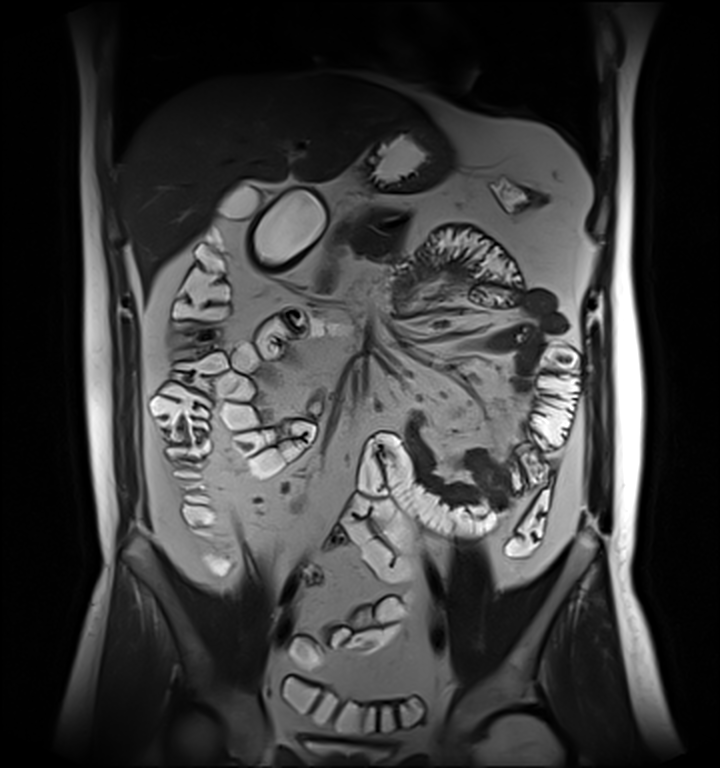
Coronal T2-weighted single-shot (HASTE) MR enterography.
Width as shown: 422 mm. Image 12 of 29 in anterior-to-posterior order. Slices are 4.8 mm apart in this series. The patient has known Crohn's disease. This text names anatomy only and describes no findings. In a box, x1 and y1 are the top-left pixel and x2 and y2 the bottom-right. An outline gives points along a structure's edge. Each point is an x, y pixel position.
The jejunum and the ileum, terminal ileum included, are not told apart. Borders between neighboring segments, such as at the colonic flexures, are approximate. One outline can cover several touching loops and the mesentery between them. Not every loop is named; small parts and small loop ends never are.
This slice shows the stomach on both sides of the midline, the duodenum, the small intestine (jejunum and ileum) on both sides of the midline, the cecum on the patient's right, the ascending colon on the patient's right, the transverse colon on both sides of the midline, the descending colon on the patient's left and the sigmoid colon on both sides of the midline.
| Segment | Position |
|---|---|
| stomach | box x1=244 y1=186 x2=329 y2=273; box x1=358 y1=124 x2=457 y2=195 |
| duodenum | outline 408,262 427,262 431,273 413,284 411,297 403,305 394,305 392,284 |
| small intestine (jejunum and ileum) | outline 284,308 307,312 323,324 325,333 292,341 291,355 269,364 271,377 257,378 259,405 271,412 274,422 303,416 306,402 316,392 323,394 325,405 313,445 277,475 256,479 218,417 212,382 230,369 228,350 249,340 266,316; outline 386,594 403,596 407,615 399,635 383,649 366,655 324,645 323,663 313,671 296,667 288,657 286,648 294,634 309,634 321,642 324,626 345,622 356,606 375,602; box x1=300 y1=562 x2=323 y2=587; outline 446,222 467,222 481,228 515,258 530,288 547,288 557,296 559,309 569,320 569,329 559,339 581,354 583,387 571,435 557,452 551,477 514,499 499,525 485,537 446,539 418,529 411,548 413,579 403,585 388,585 364,565 355,545 322,547 354,491 358,458 366,438 378,430 401,436 412,412 419,410 425,416 419,433 435,454 435,471 448,482 471,482 472,476 458,467 460,456 468,448 479,446 494,460 505,460 524,435 520,426 530,409 530,394 516,393 510,385 514,354 486,351 480,342 502,328 531,322 532,318 521,309 488,309 470,303 466,297 468,284 447,273 416,283 432,273 432,266 427,261 412,261 410,254 430,230 |
| cecum | box x1=202 y1=550 x2=235 y2=577 |
| ascending colon | outline 192,264 223,274 233,290 233,313 221,324 229,369 211,378 215,407 209,437 213,449 201,470 201,479 207,486 215,519 207,527 190,527 182,519 182,488 172,473 174,464 164,455 166,442 162,432 148,411 148,400 170,371 166,343 170,304 |
| transverse colon | outline 212,228 221,232 225,242 227,277 199,263 192,263 194,246; box x1=488 y1=176 x2=533 y2=215 |
| descending colon | outline 548,484 553,484 553,499 541,545 525,559 506,557 502,553 504,542 512,535 514,526 534,496 |
| sigmoid colon | outline 286,674 323,682 342,700 369,702 417,694 427,704 427,719 413,729 393,733 348,733 318,727 282,701 280,682 |